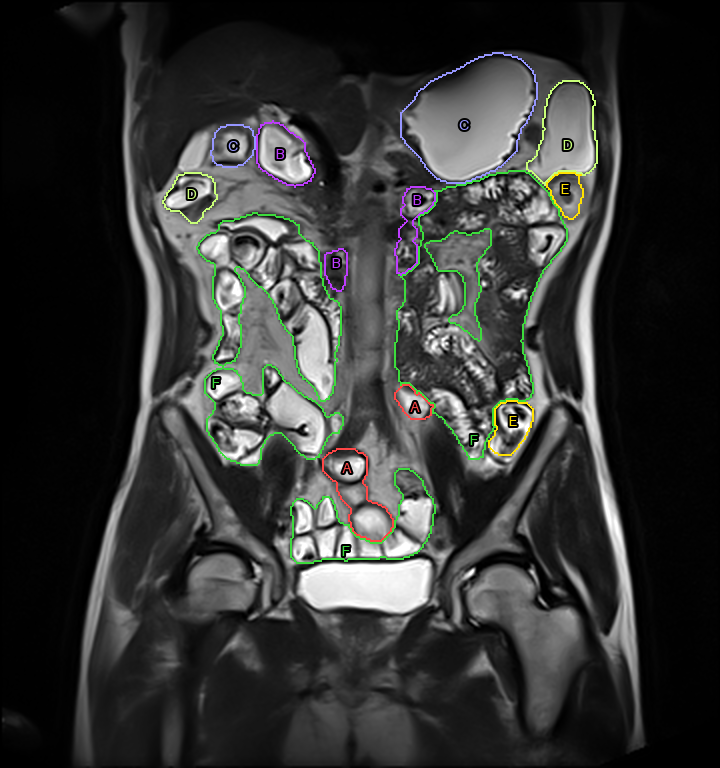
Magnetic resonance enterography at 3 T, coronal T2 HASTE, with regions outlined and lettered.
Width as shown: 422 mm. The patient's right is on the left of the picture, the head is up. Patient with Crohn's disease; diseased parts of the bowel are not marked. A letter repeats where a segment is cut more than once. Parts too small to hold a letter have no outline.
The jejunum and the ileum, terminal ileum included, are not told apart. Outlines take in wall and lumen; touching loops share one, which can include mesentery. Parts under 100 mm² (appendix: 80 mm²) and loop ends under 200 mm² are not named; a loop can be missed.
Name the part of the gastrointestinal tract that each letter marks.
A: sigmoid colon
B: duodenum
C: stomach
D: transverse colon
E: descending colon
F: small intestine